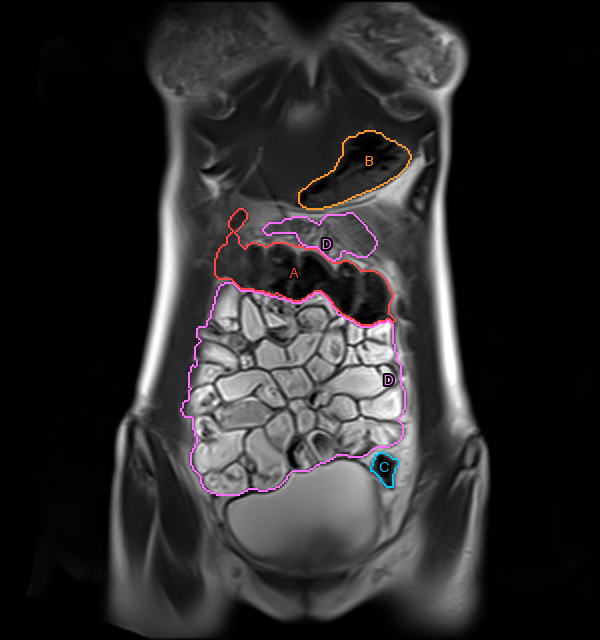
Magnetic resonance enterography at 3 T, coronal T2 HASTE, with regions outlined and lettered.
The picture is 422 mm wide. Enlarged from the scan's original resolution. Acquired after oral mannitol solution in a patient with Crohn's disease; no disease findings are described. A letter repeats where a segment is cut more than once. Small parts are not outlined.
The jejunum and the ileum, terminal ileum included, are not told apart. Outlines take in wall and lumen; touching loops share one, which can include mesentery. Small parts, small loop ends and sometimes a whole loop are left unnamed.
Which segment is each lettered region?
A: transverse colon
B: stomach
C: sigmoid colon
D: small intestine (jejunum and ileum)